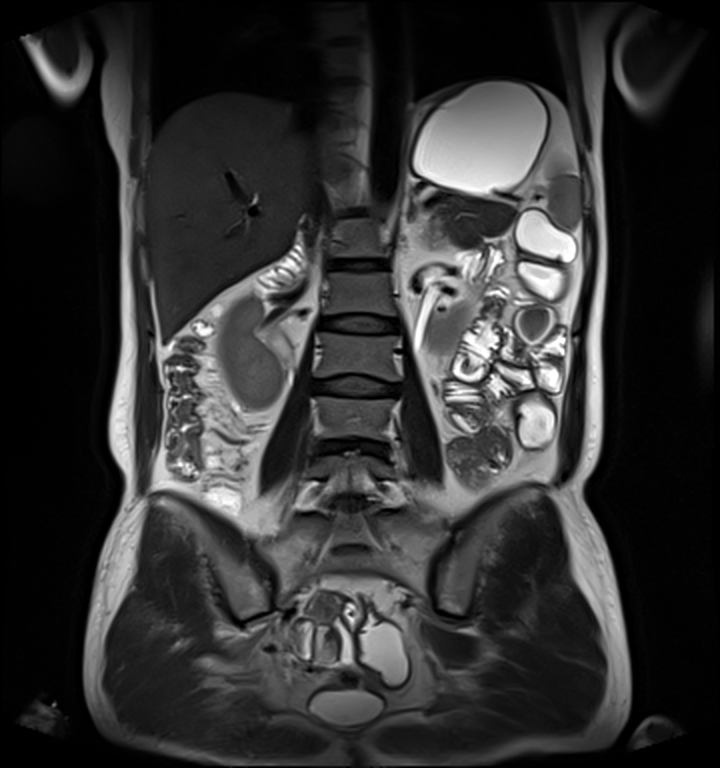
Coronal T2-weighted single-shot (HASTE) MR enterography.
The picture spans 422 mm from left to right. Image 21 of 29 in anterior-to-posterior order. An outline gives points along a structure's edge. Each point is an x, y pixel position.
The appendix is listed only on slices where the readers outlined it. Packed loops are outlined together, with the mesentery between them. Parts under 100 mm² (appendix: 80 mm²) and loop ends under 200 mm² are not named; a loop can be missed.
This slice shows the stomach on the patient's left, the duodenum on the patient's right, the small intestine on both sides of the midline, the ascending colon on the patient's right, the descending colon on the patient's left, the sigmoid colon and the rectum.
Stomach and bowel:
- Stomach: outline 488,76 525,80 549,106 549,135 527,179 505,195 476,199 414,177 408,156 426,112 464,84
- Duodenum: outline 298,238 309,254 309,265 303,279 291,289 267,297 260,295 254,285 256,276 283,256
- Small intestine: outline 204,474 211,476 212,480 233,480 243,496 237,513 218,509 206,501 204,494 210,478; outline 318,590 335,590 350,598 361,598 365,615 355,632 359,665 320,667 294,655 292,624 302,615 306,600; outline 486,242 499,244 505,254 505,265 497,279 531,302 511,318 515,335 533,348 541,346 558,326 563,326 567,345 561,366 563,389 550,395 534,387 507,406 505,423 513,457 485,485 472,489 456,477 446,457 448,442 460,432 446,417 442,382 462,332 480,309 482,293 481,283 460,275 456,256
- Ascending colon: outline 198,318 209,320 215,329 211,335 201,338 205,344 203,353 193,356 199,362 199,371 193,376 193,381 203,392 203,399 195,406 195,411 203,422 201,441 206,448 221,454 219,473 227,477 212,479 211,475 204,473 193,481 184,481 174,477 166,467 166,396 170,382 162,371 162,364 174,353 174,340 194,333 192,322
- Descending colon: outline 530,206 541,208 577,242 577,255 567,268 567,293 555,304 557,327 541,345 533,347 516,335 512,325 518,310 536,303 514,273 516,248 512,228 518,214; outline 532,390 547,394 557,410 553,441 543,451 524,451 514,433 512,404
- Sigmoid colon: outline 360,596 369,600 382,616 393,620 403,632 363,667 356,655 356,632 366,615
- Rectum: outline 400,634 403,634 411,658 411,677 397,691 388,691 379,683 371,682 387,702 377,721 357,729 334,729 308,715 306,700 316,688 333,682 344,672 367,678 364,666